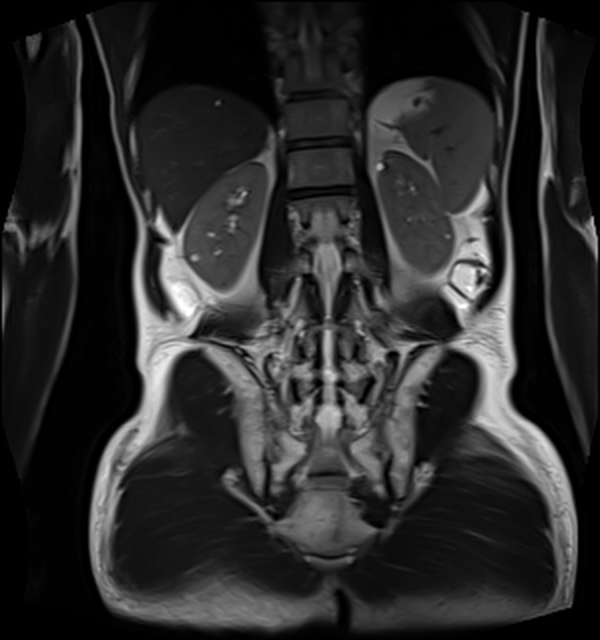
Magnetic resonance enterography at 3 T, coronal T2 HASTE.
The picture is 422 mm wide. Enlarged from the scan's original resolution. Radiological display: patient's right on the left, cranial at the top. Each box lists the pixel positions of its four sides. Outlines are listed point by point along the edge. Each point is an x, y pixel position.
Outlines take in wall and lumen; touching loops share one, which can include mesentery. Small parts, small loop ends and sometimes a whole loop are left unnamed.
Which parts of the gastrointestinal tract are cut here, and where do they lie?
Seen on this image: the stomach to the left of the midline, the ascending colon to the right of the midline, the descending colon to the left of the midline and the rectum.
The stomach is seen at box left=366, top=78, right=425, bottom=137.
The ascending colon is seen at box left=168, top=278, right=201, bottom=319.
The descending colon is seen at box left=440, top=238, right=491, bottom=309.
The rectum occupies box left=294, top=494, right=339, bottom=555.